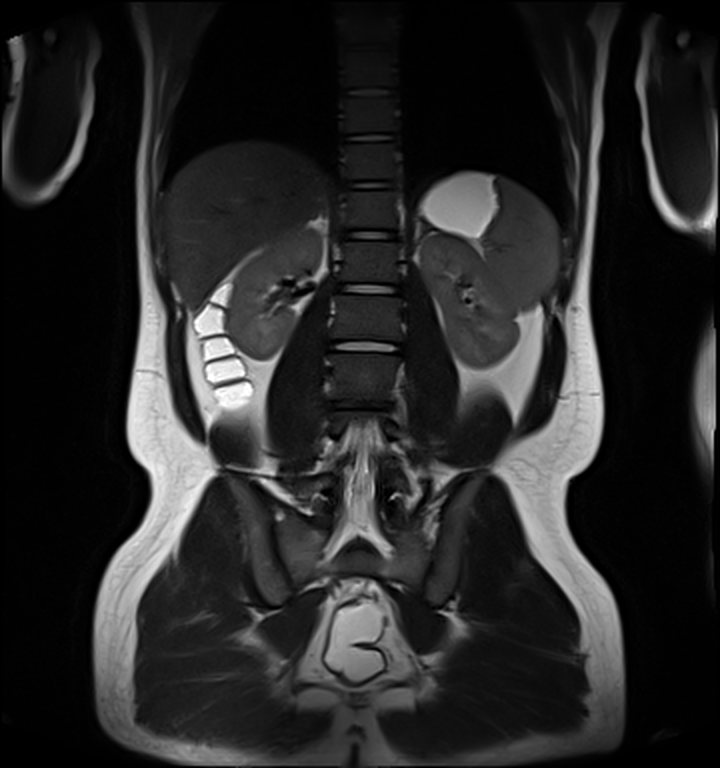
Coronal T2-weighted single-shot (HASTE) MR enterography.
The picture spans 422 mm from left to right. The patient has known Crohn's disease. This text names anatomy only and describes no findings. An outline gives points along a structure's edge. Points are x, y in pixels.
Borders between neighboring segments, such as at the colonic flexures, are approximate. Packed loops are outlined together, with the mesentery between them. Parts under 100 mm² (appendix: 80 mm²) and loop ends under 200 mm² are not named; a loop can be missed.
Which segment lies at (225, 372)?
Ascending colon.
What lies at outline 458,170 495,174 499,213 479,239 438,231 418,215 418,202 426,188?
Stomach.
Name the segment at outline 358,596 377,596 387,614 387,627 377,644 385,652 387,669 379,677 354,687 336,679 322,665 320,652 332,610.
Rectum.
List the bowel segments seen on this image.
The slice passes through the stomach on the left side, the ascending colon on the right side and the rectum.